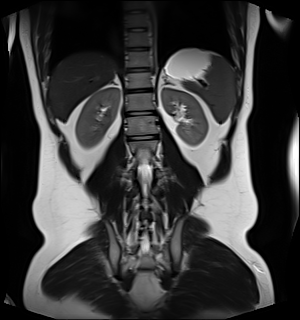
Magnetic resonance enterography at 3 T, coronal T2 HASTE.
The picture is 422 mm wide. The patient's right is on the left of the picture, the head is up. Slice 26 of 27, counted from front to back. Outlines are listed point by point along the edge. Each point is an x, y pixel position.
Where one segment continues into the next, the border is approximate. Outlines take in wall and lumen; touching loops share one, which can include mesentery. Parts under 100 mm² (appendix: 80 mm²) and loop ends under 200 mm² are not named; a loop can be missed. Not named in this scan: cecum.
The slice passes through the stomach to the left of the midline.
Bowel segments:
- Stomach: outline 182,46 196,46 211,52 211,65 202,78 180,80 173,78 164,72 163,67 168,56 174,50